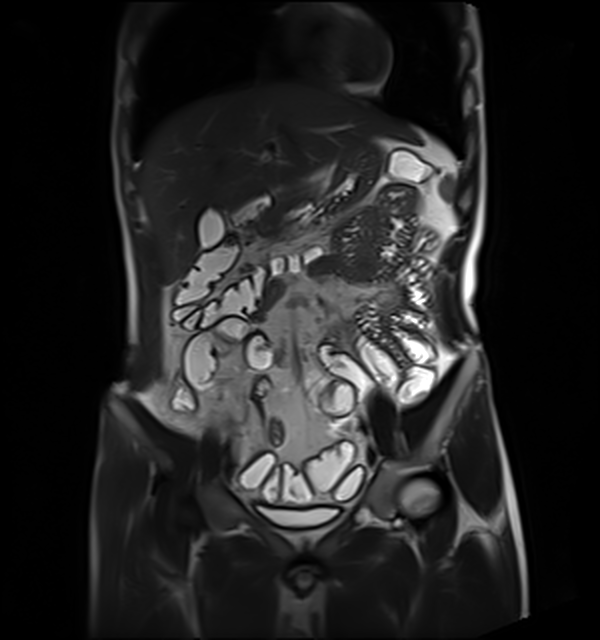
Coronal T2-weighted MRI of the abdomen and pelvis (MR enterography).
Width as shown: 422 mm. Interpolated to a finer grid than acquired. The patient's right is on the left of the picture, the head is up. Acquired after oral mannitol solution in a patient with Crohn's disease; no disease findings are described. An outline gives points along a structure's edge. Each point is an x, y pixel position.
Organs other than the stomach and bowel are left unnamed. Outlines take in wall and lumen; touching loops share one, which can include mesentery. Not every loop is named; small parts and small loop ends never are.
The slice passes through the stomach on both sides of the midline, the small intestine on both sides of the midline, the transverse colon on both sides of the midline, the descending colon to the left of the midline and the sigmoid colon to the left of the midline.
{"stomach": "outline 260,192 269,192 275,198 273,207 266,209 261,219 249,227 232,225 232,214; outline 358,142 377,144 385,156 385,165 371,191 363,199 332,213 309,229 286,233 284,212 306,200 321,200 332,187 332,178 342,156", "small intestine": "outline 278,276 287,286 285,293 265,312 265,319 257,324 271,342 275,354 273,365 265,371 250,369 242,355 242,344 236,343 219,358 211,387 197,394 197,411 172,411 170,398 174,393 174,376 180,369 182,348 188,338 196,332 209,330 222,318 253,316 262,305 266,282; outline 386,184 415,186 419,192 419,223 433,228 439,236 439,245 429,254 433,262 429,317 437,357 425,365 410,365 397,385 378,385 355,406 353,413 357,427 348,431 345,437 357,446 357,455 329,493 316,495 303,505 266,503 257,489 248,491 238,483 240,470 252,456 262,450 271,450 277,454 278,462 291,462 299,468 306,458 342,437 328,427 330,418 308,397 308,386 328,375 318,361 316,348 328,332 341,330 354,312 373,298 382,286 356,285 335,275 316,281 304,270 324,255 330,230 340,220 364,206 371,206 378,190, not counting the area inside outline 342,340 351,348 351,351 346,351 342,347; outline 258,374 265,374 271,380 271,389 263,398 263,415 260,415 250,399 250,390; outline 270,418 279,418 285,428 285,439 279,447 274,447 268,439", "transverse colon": "outline 230,232 237,234 241,253 202,304 217,298 230,284 243,278 252,266 265,264 274,256 299,254 310,246 319,246 323,253 299,273 270,277 263,286 257,309 247,317 226,315 207,329 193,331 172,323 168,315 172,309 172,288 180,283 200,252 213,248; outline 394,148 409,148 427,162 427,169 419,183 394,181 386,177 386,158", "descending colon": "outline 410,366 435,366 437,377 431,389 416,395 407,403 400,403 396,397 396,388", "sigmoid colon": "outline 356,464 365,466 365,481 361,491 347,503 334,501 330,495 334,486"}